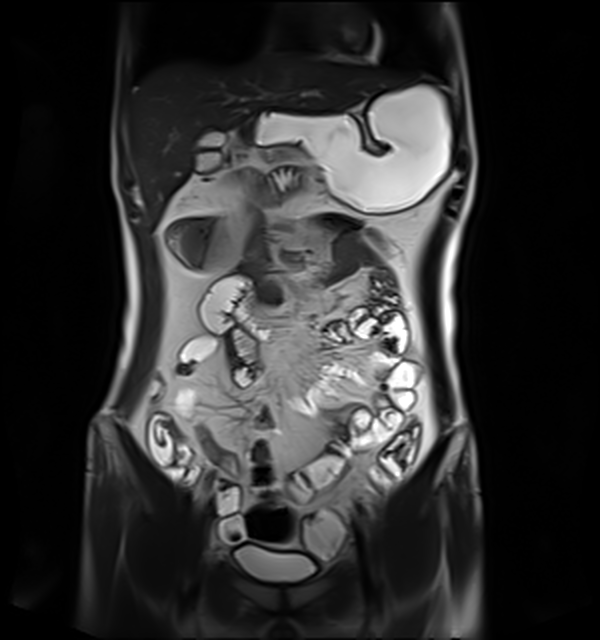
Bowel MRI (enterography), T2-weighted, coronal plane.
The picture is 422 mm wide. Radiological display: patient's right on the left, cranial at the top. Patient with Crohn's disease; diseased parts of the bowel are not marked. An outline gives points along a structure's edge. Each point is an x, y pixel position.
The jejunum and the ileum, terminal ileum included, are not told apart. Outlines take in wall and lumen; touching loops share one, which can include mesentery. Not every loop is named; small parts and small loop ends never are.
The stomach lies at outline (422, 80) (445, 90) (451, 100) (455, 151) (447, 179) (423, 203) (411, 209) (389, 215) (358, 213) (328, 195) (318, 168) (303, 151) (291, 145) (256, 147) (250, 141) (252, 122) (264, 108) (281, 108) (300, 114) (349, 112) (363, 126) (362, 114) (372, 96), excluding the area inside outline (366, 132) (367, 135) (369, 136) (369, 139) (371, 140) (371, 143) (373, 144) (373, 147) (370, 147) (368, 145) (368, 142) (366, 141).
The small bowel lies in 7 separate regions: outline (156, 376) (161, 376) (163, 389) (161, 399) (155, 407) (173, 416) (177, 427) (185, 436) (185, 441) (195, 452) (193, 461) (203, 468) (199, 481) (191, 487) (170, 481) (162, 468) (156, 465) (146, 447) (144, 428) (148, 414) (152, 411) (150, 398) (156, 389); outline (254, 208) (261, 210) (265, 229) (273, 240) (269, 247) (275, 265) (281, 270) (277, 279) (283, 290) (281, 305) (270, 307) (254, 303) (251, 306) (255, 319) (271, 330) (271, 337) (259, 344) (263, 371) (249, 387) (236, 387) (230, 379) (224, 346) (220, 345) (215, 353) (195, 366) (191, 375) (176, 375) (174, 368) (180, 346) (190, 338) (206, 333) (196, 313) (200, 298) (214, 280) (229, 274) (244, 257) (244, 246) (254, 225); outline (184, 386) (193, 388) (197, 394) (193, 413) (189, 417) (180, 415) (174, 405) (176, 392); outline (198, 424) (207, 426) (213, 439) (239, 458) (241, 469) (233, 481) (243, 490) (241, 511) (247, 537) (233, 545) (226, 545) (216, 537) (216, 514) (212, 507) (210, 474) (222, 472) (202, 451) (194, 431); outline (278, 166) (293, 166) (299, 174) (299, 183) (279, 205) (264, 207) (248, 193) (242, 176) (246, 172) (267, 174); outline (260, 438) (263, 438) (269, 444) (269, 455) (271, 457) (269, 459) (260, 459) (259, 461) (252, 463) (246, 454) (252, 447) (252, 444); outline (368, 228) (375, 228) (395, 246) (395, 253) (391, 255) (383, 251) (379, 253) (397, 274) (403, 313) (411, 330) (411, 343) (405, 357) (421, 366) (421, 377) (415, 386) (417, 401) (407, 412) (399, 431) (383, 445) (356, 453) (349, 460) (349, 467) (341, 479) (318, 491) (309, 503) (296, 505) (284, 493) (284, 478) (288, 472) (301, 468) (322, 451) (332, 437) (334, 424) (326, 421) (321, 411) (313, 417) (298, 413) (290, 407) (290, 400) (301, 396) (318, 379) (324, 362) (339, 360) (369, 376) (366, 358) (378, 347) (378, 340) (375, 337) (367, 341) (354, 339) (345, 345) (334, 345) (322, 337) (320, 331) (330, 320) (345, 318) (354, 306) (366, 301) (370, 285) (369, 267) (360, 267) (339, 283) (320, 289) (312, 285) (307, 269) (292, 269) (280, 261) (278, 252) (285, 248) (308, 258) (313, 256) (316, 260) (325, 260) (330, 255) (332, 242) (340, 234) (363, 234), excluding the area inside outline (364, 238) (367, 238) (367, 239) (369, 240) (369, 241) (371, 242) (371, 243) (373, 244) (373, 245) (375, 246) (378, 250) (379, 250) (379, 251) (376, 251) (376, 250) (374, 249) (374, 248) (372, 247) (372, 246) (370, 245) (370, 244) (368, 243) (365, 239) (364, 239) and outline (370, 378) (379, 384) (377, 391) (371, 396) (371, 407) (359, 401) (350, 401) (341, 407) (326, 409) (326, 404) (338, 395) (342, 380) (365, 386).
The transverse colon appears in 2 parts: outline (184, 216) (225, 218) (229, 233) (239, 244) (237, 263) (229, 269) (207, 273) (186, 269) (170, 253) (164, 241) (166, 226); outline (316, 212) (341, 212) (361, 218) (365, 225) (361, 229) (340, 233) (319, 253) (302, 249) (298, 247) (298, 224) (302, 218).
The descending colon is seen at outline (414, 418) (423, 428) (419, 453) (403, 477) (397, 483) (390, 483) (382, 473) (378, 452).
The sigmoid colon appears in 2 parts: outline (260, 460) (271, 462) (275, 470) (273, 487) (295, 510) (298, 520) (324, 504) (342, 498) (353, 500) (349, 533) (337, 557) (322, 561) (306, 551) (300, 545) (297, 529) (289, 543) (264, 543) (246, 535) (244, 512) (256, 501) (250, 470); outline (376, 454) (383, 477) (393, 485) (381, 495) (370, 495) (366, 491) (366, 470) (376, 459).